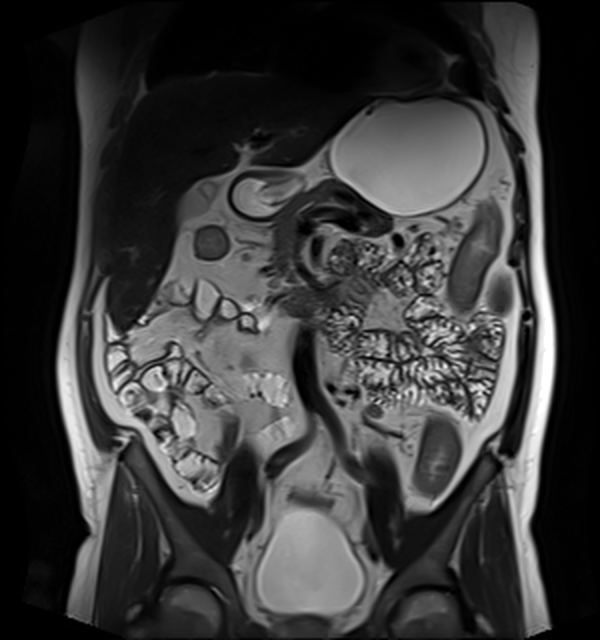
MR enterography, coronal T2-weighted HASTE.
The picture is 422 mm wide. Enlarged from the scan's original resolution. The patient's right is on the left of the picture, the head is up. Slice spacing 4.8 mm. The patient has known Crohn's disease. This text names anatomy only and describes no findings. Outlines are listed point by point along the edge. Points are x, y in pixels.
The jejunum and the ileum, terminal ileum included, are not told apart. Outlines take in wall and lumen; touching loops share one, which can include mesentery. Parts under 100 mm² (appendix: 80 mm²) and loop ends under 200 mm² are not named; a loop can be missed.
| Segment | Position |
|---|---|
| stomach | outline 252,170 299,174 303,176 305,185 285,203 264,203 258,199 258,194 266,187 266,182 253,175 242,175; outline 422,94 455,96 477,108 487,130 487,163 477,183 451,207 421,217 394,217 368,205 342,185 328,169 326,150 332,134 374,98 407,98 |
| duodenum | outline 238,176 253,176 263,180 265,187 259,190 257,199 264,204 279,202 285,206 283,211 271,219 259,221 246,221 243,217 234,215 228,207 228,184; outline 344,238 349,240 355,269 341,305 331,313 311,317 288,315 282,311 280,304 288,299 292,288 309,288 334,275 326,263 328,252 |
| small intestine | outline 108,312 111,312 115,331 127,336 129,355 136,364 141,366 155,360 162,355 164,344 175,340 194,366 203,370 224,392 231,394 231,401 221,407 206,407 199,395 183,394 197,420 193,447 206,456 218,459 216,446 224,441 222,412 229,410 237,418 235,445 227,465 221,470 219,487 213,493 200,493 180,477 170,458 158,449 150,430 118,403 104,369; outline 174,278 205,278 213,282 224,296 238,304 257,298 265,302 271,323 265,331 252,335 238,331 235,321 210,321 203,330 205,335 198,339 196,332 200,329 200,324 192,317 190,308 170,307 156,315 147,325 136,325 138,316 154,297 158,284 162,280; outline 250,370 269,370 285,376 289,403 283,409 276,409 259,397 238,397 236,392 242,385 242,376; outline 422,232 437,234 443,244 447,279 437,292 437,299 443,304 443,315 465,324 478,310 487,310 501,320 505,328 503,353 489,409 477,421 466,419 449,405 437,403 423,407 398,403 377,419 364,419 368,405 366,390 344,369 344,358 336,357 322,341 320,326 346,301 352,285 356,262 350,240 361,238 388,246 402,242 409,244, excluding the area inside outline 372,290 387,290 396,298 411,296 401,312 407,329 399,333 379,327 362,329 362,322 372,299 |
| ascending colon | outline 206,224 221,224 227,230 231,238 231,251 225,257 198,259 194,255 194,236 |
| descending colon | outline 436,412 447,414 459,430 461,459 455,465 432,463 420,455 420,436 424,431 424,424; outline 482,200 493,200 501,210 501,251 491,262 477,305 467,313 458,313 446,301 448,268 456,248 472,227 476,204 |
| sigmoid colon | outline 290,488 307,488 312,492 329,494 337,498 337,503 331,509 321,511 311,505 292,507 284,501; outline 416,456 432,464 447,464 455,470 441,497 436,497 431,503 420,499 412,489 410,474 416,465 |